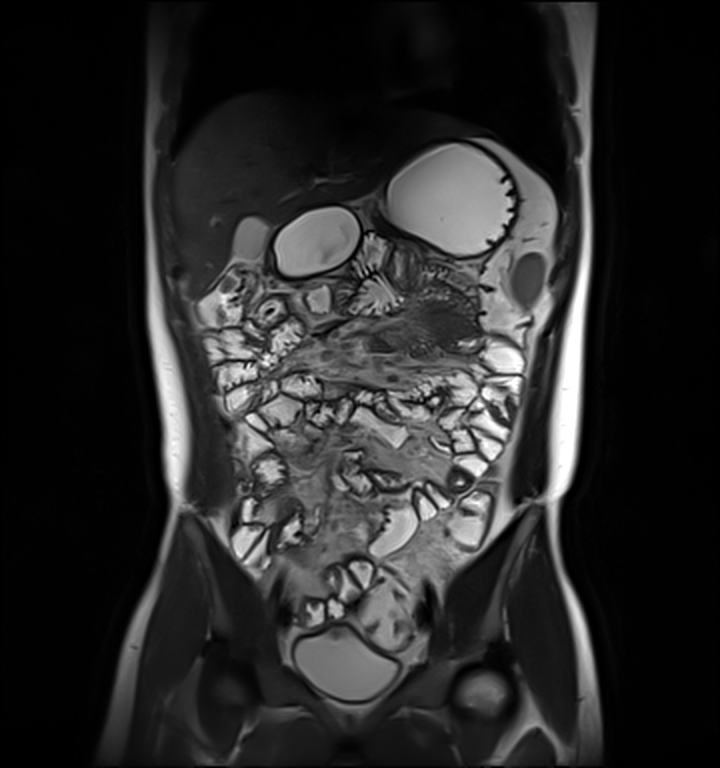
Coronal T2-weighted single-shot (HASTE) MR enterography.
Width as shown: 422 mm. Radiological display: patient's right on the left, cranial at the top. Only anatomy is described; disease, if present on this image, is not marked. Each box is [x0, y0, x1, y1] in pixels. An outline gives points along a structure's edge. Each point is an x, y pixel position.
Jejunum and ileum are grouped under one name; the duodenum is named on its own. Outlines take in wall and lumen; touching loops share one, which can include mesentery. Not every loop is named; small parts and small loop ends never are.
Stomach, 2 separate parts: box [264, 204, 361, 281]; box [374, 140, 521, 259].
Small bowel, 2 separate parts: outline 368,230 379,230 398,244 447,264 456,274 465,274 475,282 477,327 488,338 507,342 523,352 523,389 511,437 491,469 460,493 447,509 422,521 401,549 377,562 375,583 351,598 341,621 308,629 298,625 294,616 306,596 328,595 322,581 324,568 346,554 366,553 366,544 358,543 352,533 356,520 368,521 366,508 330,483 342,452 363,448 363,463 368,468 393,470 408,480 443,484 452,458 434,449 428,438 443,436 444,432 436,423 435,413 425,421 404,419 409,439 394,449 351,425 332,425 325,430 321,443 284,451 289,466 285,486 289,495 308,512 321,506 325,515 305,545 276,553 269,569 254,579 228,543 240,523 238,510 250,487 248,460 238,451 238,422 224,411 216,393 202,336 237,328 264,294 281,292 289,296 291,309 307,326 301,345 283,360 283,369 315,374 323,382 326,398 335,398 350,386 405,390 430,376 467,368 470,360 463,355 434,351 412,357 404,347 403,311 381,317 348,317 340,311 332,278 340,273; box [368, 336, 391, 353].
Cecum: outline 234,462 243,464 249,487 241,498 241,505 237,510 239,523 233,528 231,535 228,537 226,535 226,520 228,519 230,506 234,501 234,486 236,485.
Transverse colon, 3 separate parts: outline 232,264 257,270 264,280 271,282 269,289 253,304 237,327 208,331 198,323 194,304; box [294, 282, 339, 317]; outline 454,260 463,260 475,266 477,275 470,277 454,269 452,267.
The descending colon occupies outline 506,240 515,242 507,293 533,314 533,325 525,336 523,349 518,349 505,337 496,337 478,327 478,272 482,262.
The sigmoid colon occupies outline 492,468 499,472 499,489 483,545 439,581 417,576 415,615 411,618 415,643 399,653 380,651 370,643 368,630 348,611 348,604 376,583 378,568 386,558 405,556 443,532 456,502 485,480.